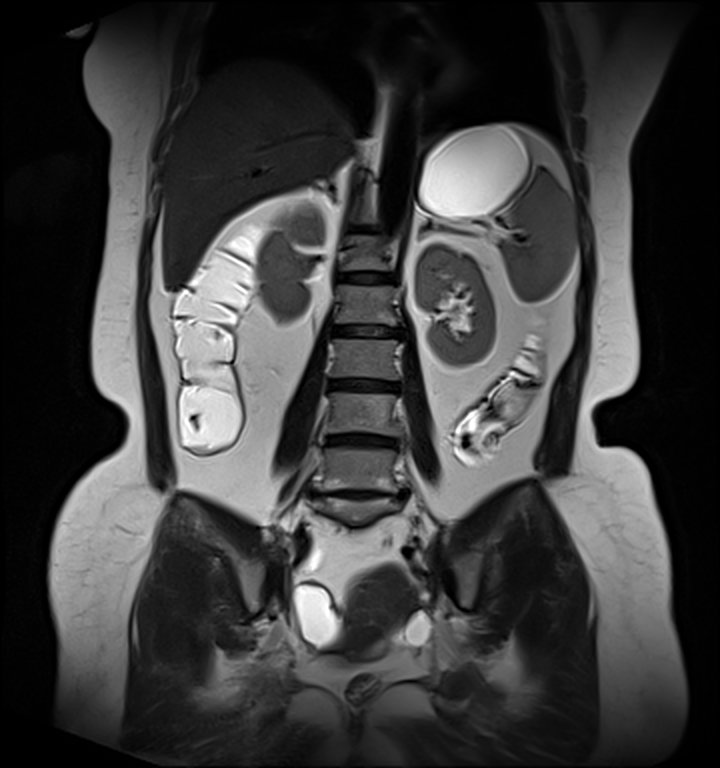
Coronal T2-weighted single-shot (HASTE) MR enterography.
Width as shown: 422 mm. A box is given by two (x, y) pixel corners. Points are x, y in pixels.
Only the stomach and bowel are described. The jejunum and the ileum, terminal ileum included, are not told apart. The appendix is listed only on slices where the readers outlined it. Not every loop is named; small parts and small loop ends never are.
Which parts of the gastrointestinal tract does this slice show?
This slice shows the stomach on the patient's left, the ascending colon on the patient's right, the descending colon on the patient's left, the sigmoid colon and the rectum.
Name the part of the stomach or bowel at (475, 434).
Descending colon.
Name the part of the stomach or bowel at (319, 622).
Sigmoid colon.
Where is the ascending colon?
Box (168, 224)-(269, 457).